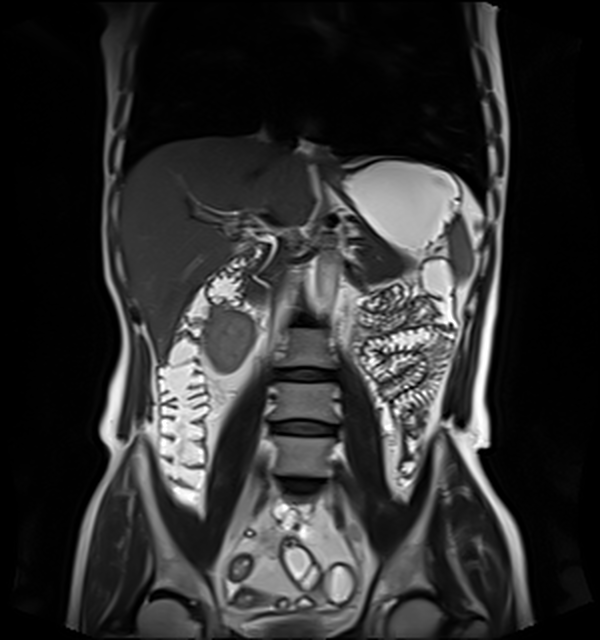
Coronal T2-weighted single-shot (HASTE) MR enterography.
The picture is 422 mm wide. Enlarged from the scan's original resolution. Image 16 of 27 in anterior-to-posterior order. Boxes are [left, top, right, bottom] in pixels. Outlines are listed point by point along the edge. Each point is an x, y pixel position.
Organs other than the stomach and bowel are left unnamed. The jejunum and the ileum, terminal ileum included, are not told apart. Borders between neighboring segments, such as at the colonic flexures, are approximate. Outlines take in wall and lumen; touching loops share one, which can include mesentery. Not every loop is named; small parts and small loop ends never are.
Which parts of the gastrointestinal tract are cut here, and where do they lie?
The stomach occupies box [336, 158, 461, 255].
The duodenum lies at outline 248,236 255,236 260,242 273,244 263,267 245,282 247,301 256,312 265,310 269,314 263,327 249,313 225,305 210,305 204,295 204,284 208,276 221,268 234,254 239,254 244,249 244,240.
Small intestine (jejunum and ileum), 4 separate parts: outline 240,550 247,550 251,554 251,569 239,582 241,587 247,586 258,594 263,592 270,598 285,598 285,611 274,609 271,603 264,603 261,607 234,607 226,601 222,580 228,577 228,562; box [272, 498, 309, 533]; outline 300,590 302,592 307,592 307,595 317,605 315,607 312,607 311,609 308,609 307,611 302,611 301,609 298,609 296,607 296,604 294,603 294,600 296,598 308,597 307,595 304,595; box [354, 282, 453, 437].
The cecum is seen at box [174, 488, 199, 503].
The ascending colon lies at box [156, 316, 211, 487].
Transverse colon: box [184, 288, 209, 323].
Descending colon, 2 separate parts: outline 422,412 427,412 427,425 419,438 417,467 411,476 411,483 409,477 400,477 398,481 402,428 413,426; outline 436,254 447,258 455,282 455,315 459,327 453,341 434,325 432,302 418,283 418,268 422,260.
Sigmoid colon: outline 288,534 295,534 299,538 297,543 303,544 324,570 334,562 343,562 353,568 357,576 357,591 349,603 316,603 307,591 298,589 286,577 276,554 278,544.